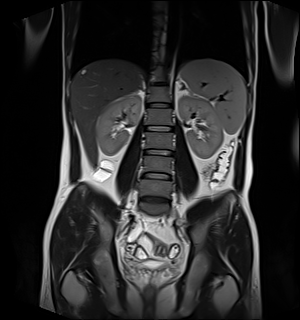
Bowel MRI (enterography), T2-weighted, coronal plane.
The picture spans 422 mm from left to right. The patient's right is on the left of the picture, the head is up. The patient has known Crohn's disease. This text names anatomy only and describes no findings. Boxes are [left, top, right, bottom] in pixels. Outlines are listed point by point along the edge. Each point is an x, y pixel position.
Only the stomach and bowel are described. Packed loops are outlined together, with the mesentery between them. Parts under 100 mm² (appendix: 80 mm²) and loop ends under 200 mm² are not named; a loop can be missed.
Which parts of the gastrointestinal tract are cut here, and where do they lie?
The slice passes through the jejunum/ileum on both sides of the midline, the ascending colon on the patient's right, the descending colon on the patient's left and the sigmoid colon.
Jejunum/ileum, 2 separate parts: box [125, 219, 152, 259]; outline 213,163 214,164 212,166 210,180 206,181 204,179 205,177 203,175 202,172.
The ascending colon is seen at box [93, 159, 113, 182].
The descending colon occupies outline 232,139 234,139 235,143 231,156 229,171 225,180 220,185 219,188 214,191 209,188 208,182 211,180 212,171 215,166 215,160 221,150 221,147.
Sigmoid colon: outline 144,232 151,234 162,241 166,245 177,243 180,247 179,253 177,256 171,259 166,256 156,256 153,253 153,241.